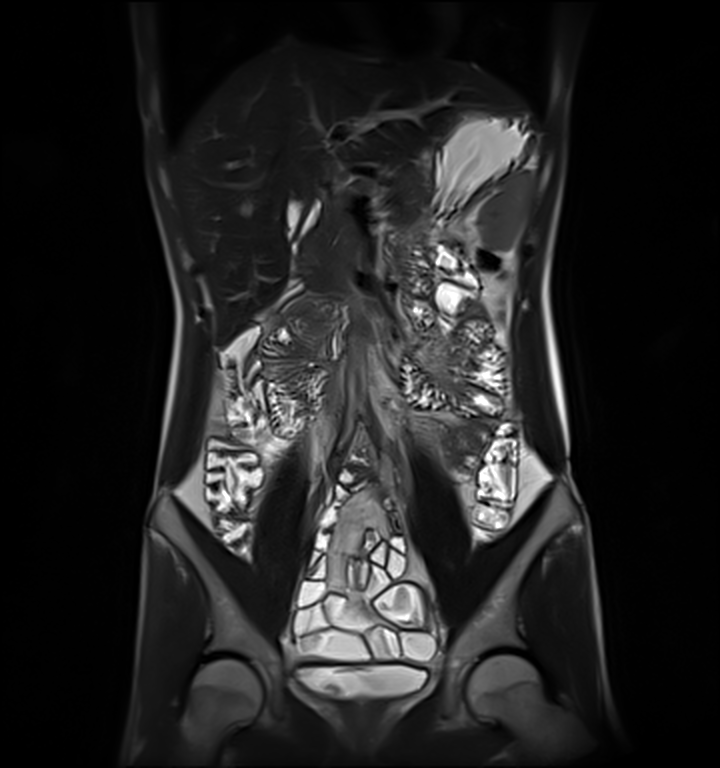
Magnetic resonance enterography at 3 T, coronal T2 HASTE.
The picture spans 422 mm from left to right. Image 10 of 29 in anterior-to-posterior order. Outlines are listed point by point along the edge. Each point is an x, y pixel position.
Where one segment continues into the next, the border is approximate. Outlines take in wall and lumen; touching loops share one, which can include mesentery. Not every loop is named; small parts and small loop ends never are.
The stomach lies at outline 454,96 497,96 523,102 535,114 535,143 525,163 486,187 467,211 438,217 428,203 430,166 432,152 450,123 448,106.
The duodenum appears in 4 parts: outline 290,274 299,274 307,289 291,304 289,317 284,319 278,315 278,302; outline 314,196 323,200 323,215 317,227 299,240 297,253 292,253 284,206 288,200 303,204; outline 332,298 343,298 349,306 349,323 339,355 330,355 334,324 338,323 330,307; outline 390,228 399,230 409,246 405,257 388,259 382,253 384,232.
The small intestine lies in 4 separate regions: outline 308,304 319,304 327,312 327,329 317,338 315,353 299,358 313,360 327,372 323,403 313,421 289,447 266,453 270,418 258,346 270,330 291,324; outline 358,446 367,446 371,450 373,481 339,508 333,539 327,548 327,589 345,594 352,604 365,610 374,624 389,626 396,632 433,636 435,655 429,661 412,661 407,657 367,661 322,659 300,653 292,637 294,598 312,549 318,514 340,466; outline 386,498 395,504 401,531 407,540 407,569 399,579 386,585 368,601 361,591 348,585 346,562 350,556 360,553 362,532 366,528 375,528 384,538 392,531 390,518 384,509; outline 416,236 437,242 435,311 444,320 455,320 470,302 479,300 507,354 507,373 513,384 507,417 515,425 504,421 495,426 493,441 469,481 460,481 448,465 442,447 442,424 436,416 408,407 396,387 396,370 404,354 409,354 438,384 447,386 450,381 448,338 437,329 418,329 398,303 404,287 400,260 408,255.
The cecum lies at outline 204,500 218,512 235,510 236,516 251,520 241,549 228,547 216,535.
The ascending colon occupies outline 230,432 259,454 265,479 251,494 247,507 218,511 204,499 204,442 212,434.
The transverse colon lies in 2 separate regions: outline 250,322 259,322 263,328 255,353 263,364 269,425 259,441 244,443 234,437 228,423 228,398 218,367 218,348; outline 460,216 471,216 477,237 492,254 501,256 501,269 482,273 481,295 459,315 448,317 434,305 434,290 440,279 438,242 444,239 446,224.
The descending colon occupies outline 504,422 513,424 519,432 517,501 511,507 476,501 474,497 476,472 494,441 496,426.
Sigmoid colon, 2 separate parts: outline 398,580 413,580 427,590 431,604 429,633 402,631 372,609 372,598; outline 478,502 505,506 513,517 501,529 482,529 472,519 472,508.